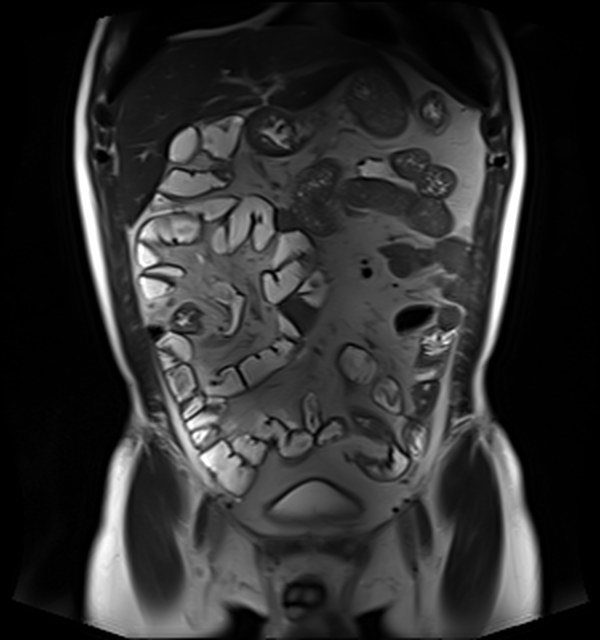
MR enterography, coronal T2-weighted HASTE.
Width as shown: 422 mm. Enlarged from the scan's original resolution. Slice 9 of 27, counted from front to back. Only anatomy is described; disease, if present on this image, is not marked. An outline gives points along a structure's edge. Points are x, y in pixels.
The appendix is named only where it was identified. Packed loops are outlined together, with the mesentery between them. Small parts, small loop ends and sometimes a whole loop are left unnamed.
This slice shows the stomach on both sides of the midline, the small intestine on both sides of the midline, the ascending colon to the right of the midline, the transverse colon to the left of the midline and the sigmoid colon to the left of the midline.
{"stomach": "outline 262,106 287,114 305,128 307,141 299,151 283,157 270,157 258,153 246,141 246,116; outline 360,80 381,80 401,98 405,108 405,127 401,133 393,137 378,137 354,121 348,105 348,90", "small intestine": "outline 410,148 427,152 432,164 445,166 457,176 455,189 443,201 455,220 449,235 469,248 467,303 460,305 456,301 451,304 461,310 461,317 455,322 457,333 439,380 437,401 429,414 431,427 425,453 412,459 404,449 404,426 414,411 410,392 416,381 414,362 418,355 418,338 438,321 440,310 450,303 430,278 432,274 434,280 438,274 446,278 452,276 437,265 424,267 403,279 392,275 386,258 380,253 380,246 394,240 405,240 418,248 427,248 436,240 410,229 401,215 373,205 344,205 336,199 331,204 335,216 333,231 313,236 319,267 329,280 319,317 311,333 303,340 301,349 285,367 227,402 225,423 233,424 240,432 247,432 252,429 258,414 282,420 297,418 304,394 313,392 324,418 341,416 347,422 347,435 314,447 305,459 297,463 282,459 272,449 257,468 249,491 243,497 234,497 224,491 198,461 198,452 190,443 178,408 164,383 152,342 166,335 164,326 168,325 172,312 180,304 193,302 203,312 203,331 191,336 191,365 194,368 205,366 217,370 269,346 278,335 280,312 262,297 260,272 272,263 272,246 258,253 249,243 244,243 229,255 214,253 205,239 168,247 165,259 183,266 185,275 177,282 169,305 148,305 136,279 140,271 134,259 138,228 144,218 160,212 183,210 196,200 216,194 238,198 257,194 274,206 287,210 294,203 294,188 300,172 324,158 335,160 339,166 335,184 338,194 342,184 356,176 375,176 404,188 413,188 407,179 398,179 390,165 392,152; outline 218,282 229,282 243,292 245,309 239,331 229,341 219,347 202,347 200,340 217,334 218,326 224,319 224,308 214,299; outline 346,342 363,346 371,352 377,362 378,376 393,376 399,382 405,398 399,415 386,413 372,401 369,383 354,383 340,373 336,356", "ascending colon": "outline 228,114 241,114 245,118 243,139 231,158 231,183 213,193 186,201 183,209 152,211 150,200 156,193 158,180 172,168 201,170 220,163 200,147 202,126 206,122 221,124", "transverse colon": "outline 386,156 389,156 389,165 395,174 391,181 375,175 356,173 356,164 360,160; outline 430,90 437,90 443,96 449,114 447,125 441,133 432,133 418,117 418,102", "sigmoid colon": "outline 352,408 365,408 373,412 393,430 395,439 413,460 405,475 395,481 374,481 364,475 352,461 356,452 378,460 388,459 388,446 364,433 354,423 350,415; outline 414,304 427,304 433,311 427,321 415,331 396,333 394,316"}